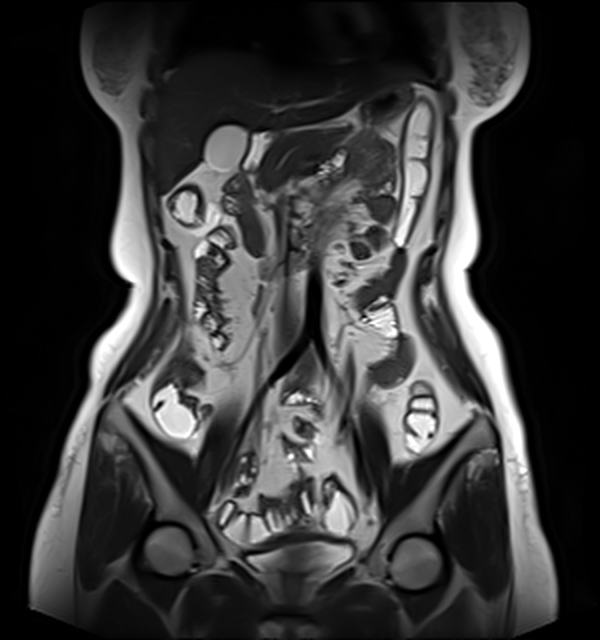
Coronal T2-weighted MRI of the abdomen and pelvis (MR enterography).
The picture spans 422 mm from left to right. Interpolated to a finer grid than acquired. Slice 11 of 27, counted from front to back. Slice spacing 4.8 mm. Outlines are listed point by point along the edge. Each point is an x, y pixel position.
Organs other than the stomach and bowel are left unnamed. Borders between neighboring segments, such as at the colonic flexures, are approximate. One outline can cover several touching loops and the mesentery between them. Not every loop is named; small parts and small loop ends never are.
Seen on this image: the stomach on the patient's left, the duodenum, the small intestine on both sides of the midline, the appendix on the patient's right, the cecum on the patient's right, the ascending colon on the patient's right, the transverse colon on both sides of the midline and the sigmoid colon on the patient's left.
The stomach is seen at outline 390,84 411,86 413,99 407,109 385,125 372,125 362,121 362,104 380,88.
Duodenum, 3 separate parts: outline 250,130 275,132 277,141 255,173 242,173 238,164 248,145; outline 266,254 277,254 281,260 269,281 258,275 258,264; outline 330,206 339,210 339,219 317,240 303,260 303,265 292,269 288,261 288,250 294,245 296,236 302,230 307,230 316,216.
Small intestine, 12 separate parts: outline 192,364 199,364 205,372 205,387 199,391 192,391 184,385 186,372; outline 216,226 233,228 237,240 237,247 230,247 227,252 231,265 219,274 219,295 229,302 223,304 221,312 227,320 221,331 231,340 229,347 225,349 212,347 208,339 210,330 206,329 203,321 190,317 196,281 192,248; outline 246,452 255,454 259,471 251,493 243,499 236,499 233,505 257,514 260,494 283,500 284,486 300,481 298,470 301,466 303,473 313,478 313,513 309,514 307,523 290,525 279,535 249,543 236,543 222,531 216,523 216,508 222,500 236,499 224,493 222,476 224,470; outline 234,174 243,174 253,190 255,203 251,207 257,212 265,242 265,251 259,257 246,249 238,220 231,213 224,213 218,201 220,196 226,195 222,191 224,182; outline 258,286 263,288 263,299 261,300 261,311 256,313 254,311 254,296; outline 290,388 315,392 317,399 321,400 325,406 325,419 321,421 314,419 310,411 311,405 286,405 282,403 280,399 282,392; outline 280,434 291,438 296,444 303,444 304,446 306,444 311,444 312,446 315,446 315,449 317,450 315,457 313,459 308,459 307,461 300,461 299,459 292,461 291,459 288,459 288,456 282,447 282,438 280,437; outline 296,416 315,424 317,433 314,433 311,439 300,437 294,433 292,418; outline 366,130 375,132 378,140 393,142 399,158 399,179 387,192 397,207 385,219 374,217 369,203 356,203 356,192 366,187 359,179 346,175 333,187 328,187 318,175 318,164 322,160 333,156 348,140; outline 370,224 381,224 387,230 387,245 379,251 372,249 369,255 354,251 352,236 365,234; outline 374,276 401,282 397,288 397,297 389,301 397,306 399,331 411,336 413,340 415,365 409,377 392,389 383,401 370,405 368,390 372,376 368,371 368,362 382,357 388,340 383,333 370,327 360,317 362,312 356,307 356,290 365,286 366,280; outline 396,248 405,248 407,250 407,263 405,264 405,267 396,265 395,263 388,263.
The appendix is seen at outline 202,404 211,404 213,411 201,423 198,423 194,416.
The cecum is seen at outline 162,370 185,376 185,391 199,400 193,416 199,429 191,439 170,441 150,417 148,400 152,384.
Ascending colon: outline 180,338 185,338 191,346 191,365 185,370 185,375 166,371 166,362.
The transverse colon lies in 2 separate regions: outline 188,182 197,184 203,190 203,197 212,204 217,204 219,213 229,216 231,221 220,221 217,225 212,225 205,235 192,235 172,221 168,217 166,202 180,186; outline 416,96 427,96 435,110 431,183 407,243 398,245 392,239 392,228 400,203 400,136 408,106.
The sigmoid colon lies in 2 separate regions: outline 332,472 341,478 359,508 357,523 347,535 328,531 320,525 320,520 326,513 320,482; outline 416,380 425,380 433,388 439,406 439,429 433,441 419,455 412,455 404,447 406,432 402,427 402,416 408,409 408,388.